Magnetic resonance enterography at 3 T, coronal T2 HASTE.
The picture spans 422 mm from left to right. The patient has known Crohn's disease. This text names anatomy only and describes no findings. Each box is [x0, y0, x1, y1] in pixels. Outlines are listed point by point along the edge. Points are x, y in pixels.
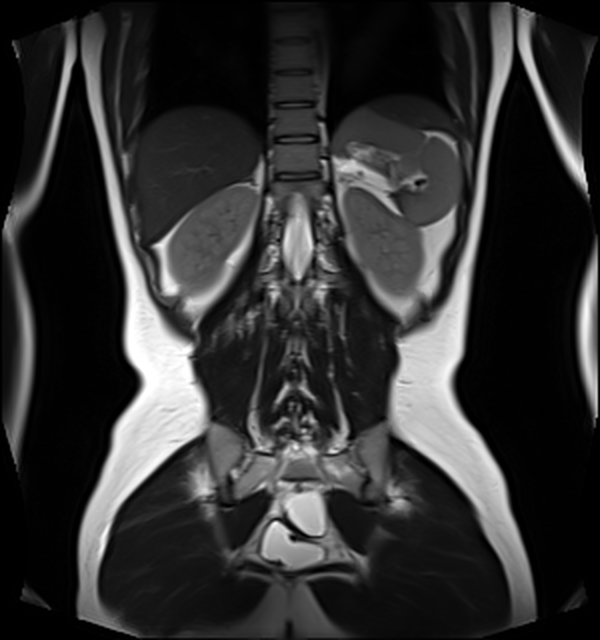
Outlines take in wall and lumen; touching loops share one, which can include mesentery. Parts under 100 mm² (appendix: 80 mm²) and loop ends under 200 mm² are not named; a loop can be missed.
{"stomach": "box [332, 142, 391, 177]", "rectum": "box [256, 488, 327, 573]"}